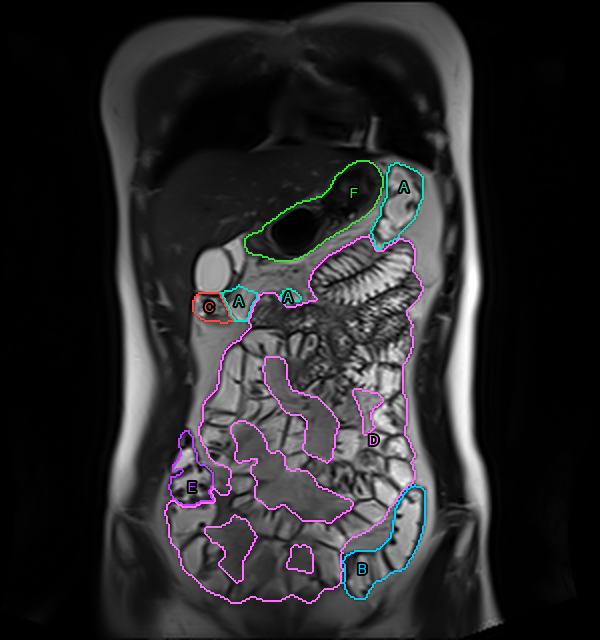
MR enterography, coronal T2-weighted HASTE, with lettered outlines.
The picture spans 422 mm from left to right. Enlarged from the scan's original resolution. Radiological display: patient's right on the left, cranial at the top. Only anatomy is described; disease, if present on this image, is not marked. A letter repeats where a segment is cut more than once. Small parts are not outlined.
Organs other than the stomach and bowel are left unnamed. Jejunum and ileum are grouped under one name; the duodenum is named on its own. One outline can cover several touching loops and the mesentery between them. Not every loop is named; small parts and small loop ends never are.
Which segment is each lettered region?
A: transverse colon
B: sigmoid colon
C: ascending colon
D: small intestine (jejunum and ileum)
E: cecum
F: stomach